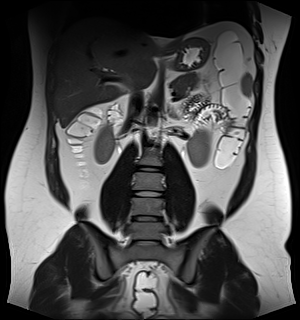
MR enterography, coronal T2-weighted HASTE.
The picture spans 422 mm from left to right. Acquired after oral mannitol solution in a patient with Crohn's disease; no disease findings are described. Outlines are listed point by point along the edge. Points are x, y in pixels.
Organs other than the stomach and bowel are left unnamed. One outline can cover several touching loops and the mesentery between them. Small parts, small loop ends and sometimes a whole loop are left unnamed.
The slice passes through the stomach to the left of the midline, the duodenum to the right of the midline, the small intestine (jejunum and ileum) to the left of the midline, the ascending colon to the right of the midline, the transverse colon to the left of the midline, the descending colon to the left of the midline, the sigmoid colon and the rectum.
{"stomach": "outline 191,37 200,37 205,39 210,45 209,55 202,66 191,70 178,71 174,68 174,61 177,56 178,49 186,39", "duodenum": "outline 114,103 119,104 119,107 123,114 122,124 116,135 114,133 112,126 108,123 106,119 106,111 109,106", "small intestine (jejunum and ileum)": "outline 195,94 207,96 210,98 212,103 219,104 225,109 229,122 223,132 221,132 219,127 214,123 208,123 204,126 195,127 191,122 185,121 182,118 182,103", "ascending colon": "outline 92,107 100,108 102,110 102,116 100,124 90,135 83,139 83,159 85,161 84,167 87,171 87,175 85,178 82,178 80,176 82,169 76,163 77,160 66,140 67,137 65,130 82,111", "transverse colon": "outline 225,30 231,30 235,33 238,40 242,45 243,51 228,47 214,50 218,35", "descending colon": "outline 224,48 243,52 245,70 241,77 240,85 242,93 251,102 251,109 246,125 246,134 235,160 228,167 218,169 213,165 213,156 218,140 225,133 231,120 227,114 226,109 220,102 221,87 217,77 218,71 213,64 213,53 215,50", "sigmoid colon": "outline 150,272 153,272 156,274 158,278 157,286 153,289 150,287 150,282 151,281 149,278", "rectum": "outline 142,270 149,271 149,287 156,293 158,297 157,312 150,319 141,318 130,307 133,299 134,277"}